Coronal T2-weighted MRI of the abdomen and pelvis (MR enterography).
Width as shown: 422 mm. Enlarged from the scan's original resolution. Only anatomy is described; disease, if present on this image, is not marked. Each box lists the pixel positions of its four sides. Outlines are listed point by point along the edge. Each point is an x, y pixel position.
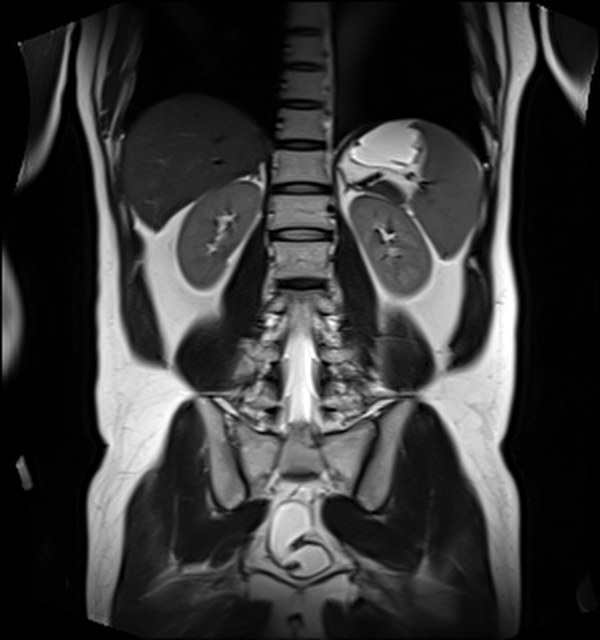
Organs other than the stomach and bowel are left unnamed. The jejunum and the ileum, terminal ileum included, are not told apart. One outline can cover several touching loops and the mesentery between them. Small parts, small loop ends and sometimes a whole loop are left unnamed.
This slice shows the stomach on the patient's left and the rectum.
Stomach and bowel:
- Stomach: box left=348, top=118, right=421, bottom=169
- Rectum: box left=264, top=500, right=333, bottom=581